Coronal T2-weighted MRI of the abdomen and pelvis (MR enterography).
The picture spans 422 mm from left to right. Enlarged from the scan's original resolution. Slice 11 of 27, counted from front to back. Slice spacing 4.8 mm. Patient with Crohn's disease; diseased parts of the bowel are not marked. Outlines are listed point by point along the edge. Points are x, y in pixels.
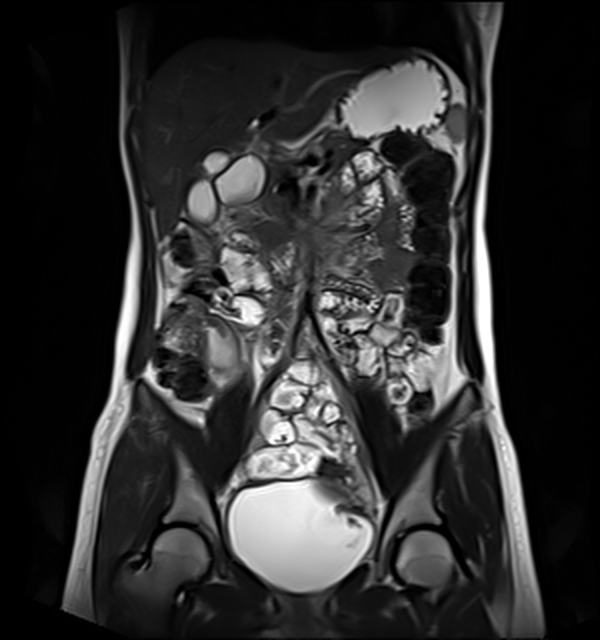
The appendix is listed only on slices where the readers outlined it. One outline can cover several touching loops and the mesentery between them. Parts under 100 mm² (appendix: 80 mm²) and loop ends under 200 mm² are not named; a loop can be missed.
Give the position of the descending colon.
Outline (392, 132) (411, 132) (427, 136) (432, 146) (441, 146) (453, 156) (457, 173) (416, 179) (404, 187) (404, 174) (390, 167) (380, 151) (382, 138).
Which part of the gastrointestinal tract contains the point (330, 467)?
Sigmoid colon.
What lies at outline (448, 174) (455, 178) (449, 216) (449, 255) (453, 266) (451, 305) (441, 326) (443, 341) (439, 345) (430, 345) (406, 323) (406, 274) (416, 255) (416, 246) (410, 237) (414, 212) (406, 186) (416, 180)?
Transverse colon.
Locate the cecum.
Outline (204, 318) (203, 367) (207, 393) (199, 401) (180, 401) (171, 389) (158, 385) (158, 370) (152, 365) (150, 354) (158, 347) (162, 320) (183, 322).
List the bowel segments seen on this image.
This slice shows the stomach on the left side, the duodenum, the jejunum/ileum on both sides, the cecum on the right side, the ascending colon on the right side, the transverse colon on the left side, the descending colon on the left side and the sigmoid colon.